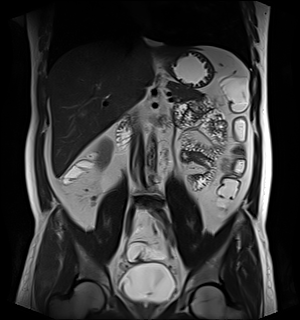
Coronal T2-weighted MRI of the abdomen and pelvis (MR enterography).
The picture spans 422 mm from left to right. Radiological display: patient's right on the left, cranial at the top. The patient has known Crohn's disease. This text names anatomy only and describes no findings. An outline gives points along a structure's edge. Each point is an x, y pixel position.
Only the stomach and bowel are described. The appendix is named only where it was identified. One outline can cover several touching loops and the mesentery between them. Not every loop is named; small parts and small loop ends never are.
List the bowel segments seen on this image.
The slice passes through the stomach on the patient's left, the duodenum on both sides of the midline, the small intestine (jejunum and ileum) on the patient's left, the ascending colon on the patient's right, the descending colon on the patient's left and the sigmoid colon.
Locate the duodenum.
Outline (124, 115) (128, 115) (129, 117) (132, 135) (126, 148) (120, 149) (116, 145) (115, 130) (120, 119); outline (177, 102) (186, 102) (188, 107) (182, 118) (176, 124) (173, 123) (170, 129) (166, 130) (161, 127) (159, 119) (160, 117) (165, 115) (170, 116) (171, 109) (173, 105).
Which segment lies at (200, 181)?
Small intestine (jejunum and ileum).
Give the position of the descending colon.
Outline (238, 116) (243, 116) (246, 120) (246, 139) (243, 143) (246, 167) (242, 176) (239, 178) (240, 186) (235, 198) (226, 210) (221, 210) (216, 205) (216, 189) (220, 184) (221, 177) (227, 173) (231, 167) (233, 159) (231, 150) (237, 143) (232, 136) (232, 122); outline (231, 75) (245, 77) (248, 80) (250, 100) (248, 107) (241, 113) (234, 113) (230, 110) (228, 100) (219, 85) (219, 82) (222, 78).
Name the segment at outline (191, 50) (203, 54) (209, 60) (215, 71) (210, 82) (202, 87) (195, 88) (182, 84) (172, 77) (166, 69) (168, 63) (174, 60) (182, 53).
Stomach.
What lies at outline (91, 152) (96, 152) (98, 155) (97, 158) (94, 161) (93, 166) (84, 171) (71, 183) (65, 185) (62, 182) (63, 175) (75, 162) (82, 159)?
Ascending colon.